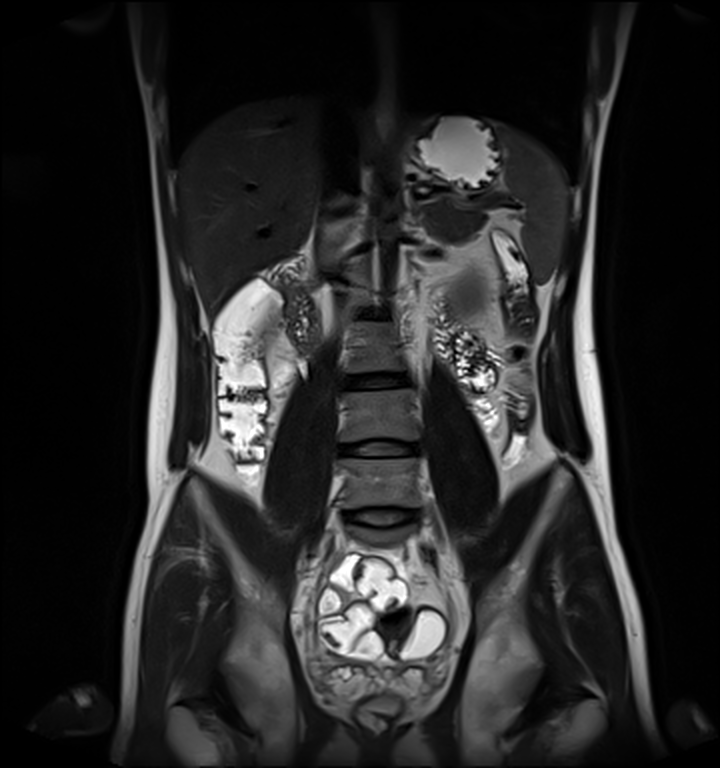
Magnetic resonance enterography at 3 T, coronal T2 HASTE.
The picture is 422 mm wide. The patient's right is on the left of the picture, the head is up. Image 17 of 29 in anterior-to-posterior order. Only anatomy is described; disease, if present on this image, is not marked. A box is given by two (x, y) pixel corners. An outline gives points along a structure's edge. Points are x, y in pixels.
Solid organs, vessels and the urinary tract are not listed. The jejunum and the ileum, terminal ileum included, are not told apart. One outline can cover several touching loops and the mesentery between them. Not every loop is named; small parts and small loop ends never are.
The slice passes through the stomach on the patient's left, the duodenum on the patient's right, the small intestine on both sides of the midline, the ascending colon on the patient's right, the descending colon on the patient's left, the sigmoid colon and the rectum.
The stomach lies at box (412, 112)-(503, 189).
Duodenum: outline (296, 252) (309, 260) (305, 287) (319, 310) (321, 322) (321, 337) (307, 357) (302, 357) (290, 343) (280, 311) (282, 300) (262, 279) (274, 264).
The small intestine lies in 3 separate regions: box (268, 358)-(295, 403); box (314, 552)-(409, 663); outline (438, 304) (452, 320) (473, 328) (488, 346) (505, 352) (507, 363) (489, 397) (499, 404) (501, 396) (501, 405) (507, 409) (499, 410) (501, 421) (493, 431) (484, 429) (454, 372) (432, 353) (430, 330).
The ascending colon occupies box (210, 278)-(281, 485).
The descending colon lies in 2 separate regions: outline (494, 226) (507, 230) (515, 238) (535, 286) (539, 323) (535, 339) (529, 346) (529, 357) (523, 365) (508, 363) (506, 359) (510, 344) (502, 317) (504, 286) (488, 239) (488, 230); box (502, 372)-(535, 469).
The sigmoid colon is seen at box (376, 604)-(449, 661).
The rectum lies at box (350, 692)-(405, 737).